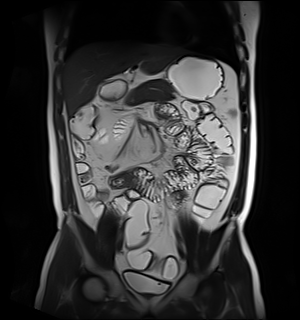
Coronal T2-weighted single-shot (HASTE) MR enterography.
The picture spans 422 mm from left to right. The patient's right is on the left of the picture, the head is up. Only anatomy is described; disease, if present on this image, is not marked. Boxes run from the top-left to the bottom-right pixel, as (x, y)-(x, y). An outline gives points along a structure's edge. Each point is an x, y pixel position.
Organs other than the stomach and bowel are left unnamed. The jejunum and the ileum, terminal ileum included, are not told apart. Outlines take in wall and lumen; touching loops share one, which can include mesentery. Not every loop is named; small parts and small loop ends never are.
The stomach appears in 2 parts: outline (105, 83) (116, 88) (121, 93) (125, 93) (124, 95) (115, 101) (103, 100) (99, 96) (98, 91) (99, 88); box (166, 55)-(224, 101).
The duodenum lies in 2 separate regions: outline (114, 79) (125, 80) (127, 82) (127, 90) (125, 92) (121, 92) (116, 87) (108, 83) (108, 82); box (154, 102)-(169, 118).
Small intestine, 3 separate parts: outline (86, 162) (91, 169) (91, 179) (97, 190) (110, 190) (111, 192) (111, 195) (102, 201) (105, 203) (105, 209) (102, 213) (101, 218) (97, 217) (86, 207) (80, 191) (80, 186) (75, 178) (74, 163); outline (170, 103) (176, 106) (182, 117) (182, 120) (188, 125) (195, 126) (198, 133) (211, 146) (214, 152) (217, 154) (217, 162) (224, 168) (224, 175) (208, 182) (197, 184) (195, 187) (188, 191) (187, 199) (182, 203) (178, 209) (169, 208) (163, 201) (154, 203) (146, 198) (139, 197) (130, 203) (124, 215) (119, 215) (110, 209) (108, 210) (108, 202) (115, 196) (121, 194) (124, 190) (123, 188) (112, 189) (109, 186) (107, 181) (110, 176) (139, 166) (150, 171) (158, 179) (165, 171) (174, 168) (172, 161) (173, 157) (181, 154) (183, 151) (175, 147) (173, 141) (174, 138) (164, 131) (166, 119) (170, 114); box (112, 119)-(127, 137).
The ascending colon is seen at outline (75, 114) (82, 117) (95, 129) (93, 135) (88, 140) (79, 136) (77, 137) (83, 143) (83, 158) (75, 157) (71, 151) (71, 130) (69, 120) (72, 117) (74, 117).
The transverse colon lies in 3 separate regions: outline (91, 103) (94, 103) (99, 107) (99, 116) (93, 123) (94, 127) (82, 116) (75, 113) (75, 111) (78, 111); box (93, 129)-(108, 143); outline (184, 99) (198, 102) (207, 101) (213, 105) (214, 110) (203, 114) (195, 120) (192, 120) (187, 117) (185, 112) (181, 107) (181, 102).
Descending colon, 2 separate parts: outline (223, 176) (229, 182) (225, 196) (217, 207) (214, 207) (211, 216) (207, 218) (203, 223) (197, 222) (193, 217) (191, 210) (195, 191) (202, 184) (211, 182); outline (211, 112) (213, 112) (221, 121) (232, 139) (234, 151) (231, 155) (233, 158) (233, 163) (229, 166) (224, 167) (218, 162) (218, 154) (215, 152) (212, 146) (196, 128) (195, 121) (203, 115).
The sigmoid colon lies in 2 separate regions: box (123, 198)-(156, 270); box (160, 255)-(179, 280).